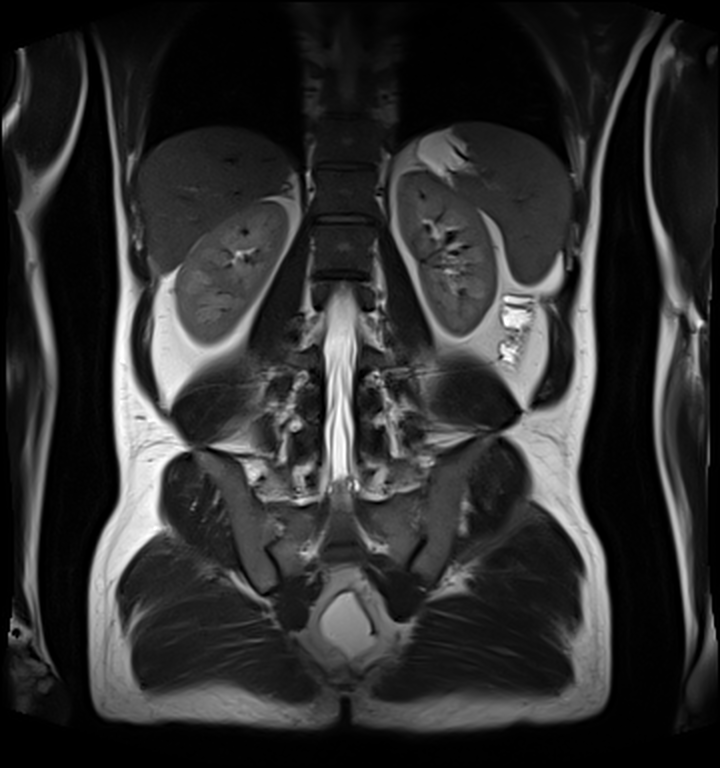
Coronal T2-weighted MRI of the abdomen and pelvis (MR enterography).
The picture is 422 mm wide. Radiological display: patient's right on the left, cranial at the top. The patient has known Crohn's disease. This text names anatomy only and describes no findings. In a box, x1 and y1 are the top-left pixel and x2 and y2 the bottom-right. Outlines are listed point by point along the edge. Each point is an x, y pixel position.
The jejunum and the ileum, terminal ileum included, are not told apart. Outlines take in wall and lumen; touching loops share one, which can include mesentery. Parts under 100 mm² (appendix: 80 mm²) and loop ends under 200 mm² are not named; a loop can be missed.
This slice shows the stomach to the left of the midline, the descending colon to the left of the midline and the rectum.
Stomach: box x1=416 y1=126 x2=473 y2=179.
The descending colon is seen at box x1=496 y1=292 x2=535 y2=373.
Rectum: box x1=316 y1=588 x2=379 y2=661.